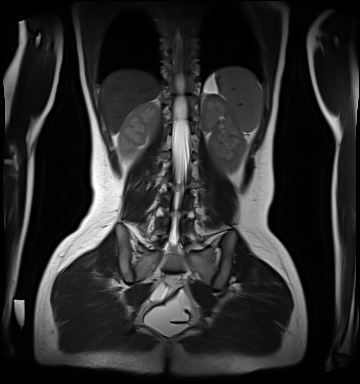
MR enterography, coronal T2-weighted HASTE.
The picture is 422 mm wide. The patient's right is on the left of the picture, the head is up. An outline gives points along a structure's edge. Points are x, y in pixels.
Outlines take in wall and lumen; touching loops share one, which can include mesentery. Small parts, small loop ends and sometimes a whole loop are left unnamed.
{"stomach": "outline 213,72 216,72 218,92 217,94 213,93 205,95 202,92 205,81", "sigmoid colon": "outline 161,281 163,281 168,286 166,296 161,301 152,301 148,296", "rectum": "outline 180,287 183,287 189,294 191,301 195,304 195,309 190,312 190,319 186,323 189,324 189,326 186,329 177,336 165,338 142,323 142,315 152,305 163,301"}